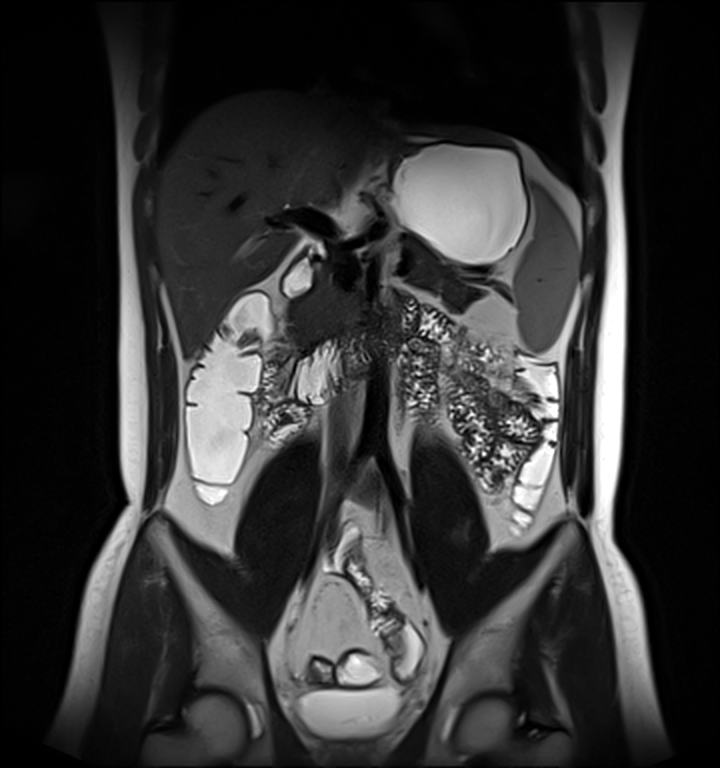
Bowel MRI (enterography), T2-weighted, coronal plane.
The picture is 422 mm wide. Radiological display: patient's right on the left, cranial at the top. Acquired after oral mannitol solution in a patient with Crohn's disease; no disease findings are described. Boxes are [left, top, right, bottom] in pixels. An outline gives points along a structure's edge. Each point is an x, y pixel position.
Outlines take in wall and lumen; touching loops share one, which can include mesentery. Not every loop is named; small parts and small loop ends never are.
Seen on this image: the stomach, the duodenum on both sides of the midline, the jejunum/ileum on both sides of the midline, the ascending colon on the patient's right, the descending colon on the patient's left and the sigmoid colon.
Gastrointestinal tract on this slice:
- Stomach: box [388, 140, 529, 267]
- Duodenum: outline 404,294 411,294 421,305 413,333 397,346 395,355 378,359 361,377 321,405 286,395 288,372 276,341 278,336 283,336 292,350 309,356 310,348 324,338 339,338 358,328 379,328; box [278, 244, 315, 299]
- Jejunum/ileum: outline 270,338 281,348 285,362 285,395 315,406 311,408 307,425 279,447 266,447 262,443 258,433 258,414 254,409 254,396 260,387 264,365 260,350; box [302, 646, 383, 689]; outline 360,546 365,569 373,583 405,614 403,627 393,635 378,637 368,629 366,606 358,592 344,579 346,568 350,560 358,557; outline 422,304 435,306 465,326 470,336 503,350 503,373 507,379 499,385 507,386 513,380 525,396 529,417 537,424 537,441 497,493 482,491 470,466 458,453 458,436 446,417 443,399 433,419 410,417 400,403 396,350 414,333, not counting the area inside outline 440,376 445,378 445,389 443,391 442,386 440,385
- Ascending colon: box [182, 290, 279, 505]
- Descending colon: outline 518,350 544,362 555,362 561,376 561,439 551,479 535,511 514,505 510,497 516,470 540,437 538,424 528,413 526,396 514,383
- Sigmoid colon: outline 348,520 355,522 355,531 361,536 357,557 349,560 343,577 328,575 324,571 324,552; box [384, 620, 427, 683]